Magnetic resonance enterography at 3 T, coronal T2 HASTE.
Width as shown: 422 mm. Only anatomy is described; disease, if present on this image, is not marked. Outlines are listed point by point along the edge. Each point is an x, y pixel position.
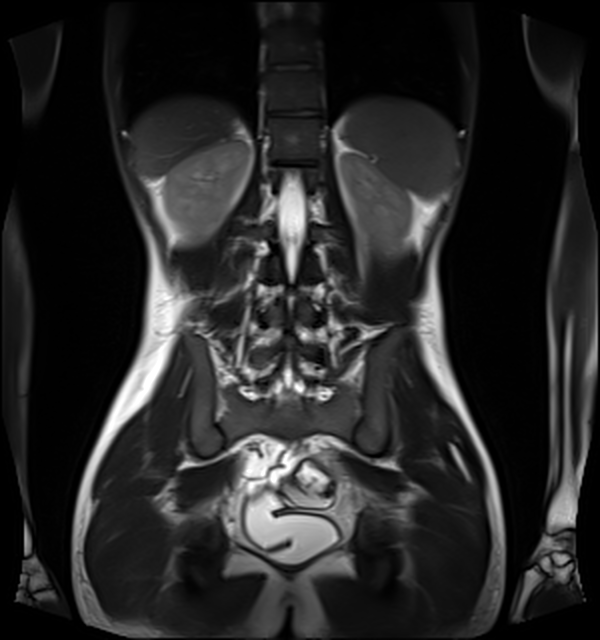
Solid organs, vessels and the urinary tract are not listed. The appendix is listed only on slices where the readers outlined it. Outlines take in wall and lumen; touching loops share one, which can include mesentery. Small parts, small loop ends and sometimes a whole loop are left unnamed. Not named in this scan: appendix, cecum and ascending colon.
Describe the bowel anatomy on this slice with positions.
The small intestine (jejunum and ileum) occupies outline (260, 444) (272, 450) (287, 450) (291, 454) (291, 469) (275, 485) (270, 483) (263, 489) (246, 489) (242, 485) (246, 458) (250, 450).
The sigmoid colon is seen at outline (306, 456) (317, 458) (335, 476) (335, 491) (330, 489) (321, 495) (312, 495) (304, 493) (295, 485) (280, 487) (292, 473) (294, 466).
Rectum: outline (268, 486) (295, 486) (312, 496) (321, 496) (330, 490) (335, 492) (335, 503) (323, 513) (339, 524) (343, 539) (329, 553) (303, 567) (282, 567) (272, 563) (263, 551) (242, 535) (240, 529) (242, 500).